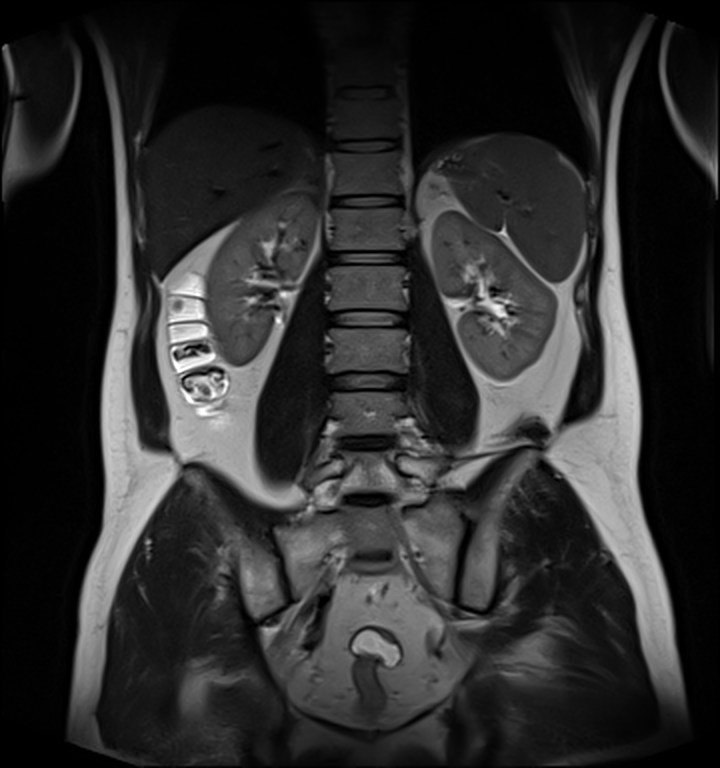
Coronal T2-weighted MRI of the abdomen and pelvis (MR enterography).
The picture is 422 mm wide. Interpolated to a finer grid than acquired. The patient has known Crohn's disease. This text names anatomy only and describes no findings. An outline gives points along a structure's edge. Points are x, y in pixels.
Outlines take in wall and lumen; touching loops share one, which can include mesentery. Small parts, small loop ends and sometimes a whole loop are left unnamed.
The slice passes through the ascending colon on the right side and the rectum.
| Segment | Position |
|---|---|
| ascending colon | outline 188,272 197,272 205,282 211,345 217,352 217,363 231,380 223,402 227,419 217,427 198,417 184,401 168,361 168,294 |
| rectum | outline 362,626 389,632 403,648 399,665 391,669 377,666 377,679 385,690 387,701 373,723 354,719 358,694 352,681 354,656 348,651 348,642 |